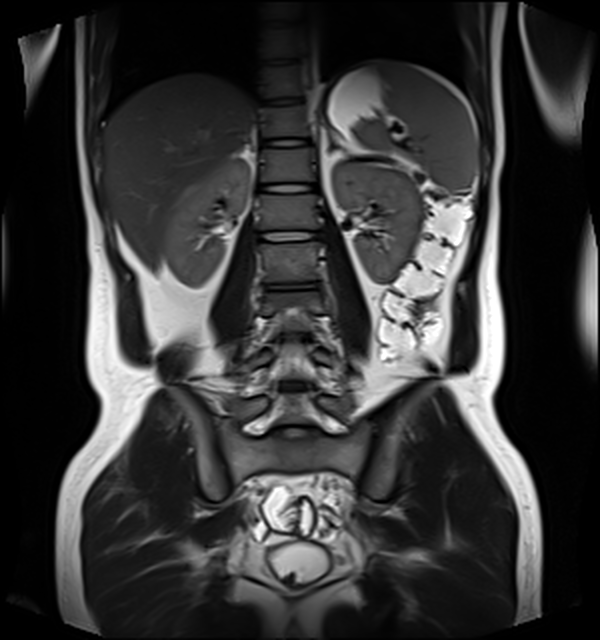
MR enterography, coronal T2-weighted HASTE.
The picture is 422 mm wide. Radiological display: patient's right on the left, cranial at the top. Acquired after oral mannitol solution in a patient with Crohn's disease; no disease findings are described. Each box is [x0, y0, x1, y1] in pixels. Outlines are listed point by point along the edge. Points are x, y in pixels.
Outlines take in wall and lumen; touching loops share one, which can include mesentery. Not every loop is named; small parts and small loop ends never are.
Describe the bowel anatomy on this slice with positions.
The stomach lies at box [324, 64, 387, 139].
Small bowel, 3 separate parts: box [252, 520, 267, 541]; outline 330,490 337,492 339,496 339,515 349,536 347,545 343,547 336,545 331,537 312,537 320,518 324,517 324,496; outline 430,302 435,302 443,314 443,333 439,343 420,341 414,327 416,316 427,312.
Descending colon: outline 426,180 437,184 446,194 473,192 477,203 463,243 449,264 443,291 435,301 429,302 427,311 416,315 413,320 421,347 397,361 382,363 378,359 376,341 376,328 382,315 380,296 410,257 420,235 420,224 426,211 420,186.
The sigmoid colon is seen at box [258, 484, 323, 537].
The rectum occupies box [264, 538, 333, 589].